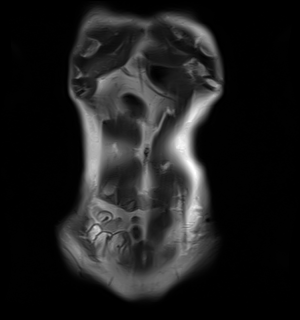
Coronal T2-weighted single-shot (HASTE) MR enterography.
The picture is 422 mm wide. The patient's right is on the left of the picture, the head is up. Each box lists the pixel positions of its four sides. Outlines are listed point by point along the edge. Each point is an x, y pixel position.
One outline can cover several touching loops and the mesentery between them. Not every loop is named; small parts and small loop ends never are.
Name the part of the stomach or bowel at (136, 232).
Sigmoid colon.
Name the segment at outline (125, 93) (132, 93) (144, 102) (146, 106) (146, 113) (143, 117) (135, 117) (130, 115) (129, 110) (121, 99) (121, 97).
Transverse colon.
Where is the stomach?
Box left=146, top=64, right=190, bottom=94.
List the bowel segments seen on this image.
The slice passes through the stomach, the jejunum/ileum, the transverse colon and the sigmoid colon.